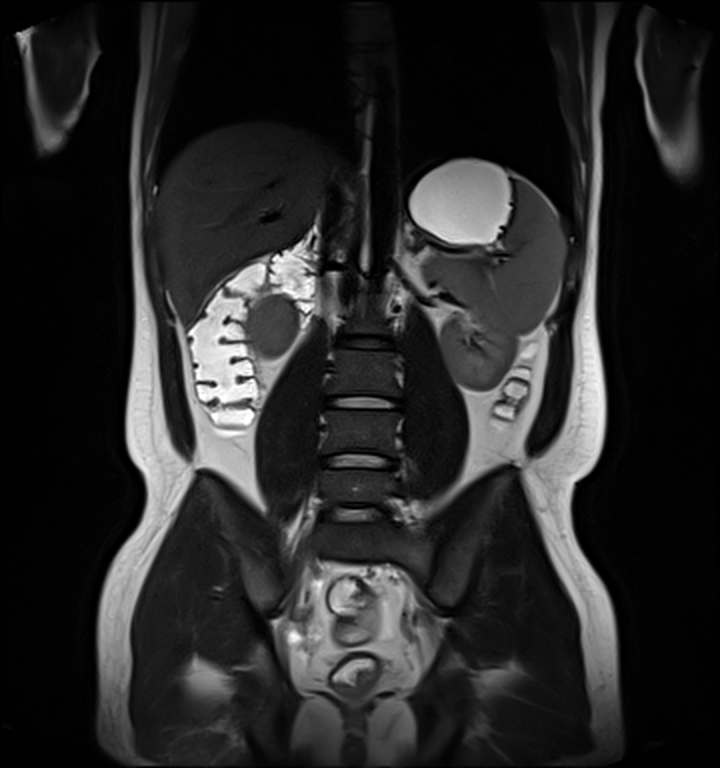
Coronal T2-weighted MRI of the abdomen and pelvis (MR enterography).
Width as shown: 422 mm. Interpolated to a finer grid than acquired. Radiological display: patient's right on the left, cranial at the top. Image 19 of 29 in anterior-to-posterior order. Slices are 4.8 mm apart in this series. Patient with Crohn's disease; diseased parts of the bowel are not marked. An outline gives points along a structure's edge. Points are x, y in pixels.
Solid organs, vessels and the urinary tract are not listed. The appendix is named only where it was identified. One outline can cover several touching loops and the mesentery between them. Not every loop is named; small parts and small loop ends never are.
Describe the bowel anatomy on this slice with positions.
The stomach is seen at outline (454, 156) (493, 160) (513, 178) (515, 213) (505, 233) (493, 245) (452, 247) (418, 229) (408, 217) (406, 194) (418, 176).
The duodenum occupies outline (312, 224) (317, 224) (321, 232) (319, 259) (315, 264) (317, 287) (321, 290) (321, 311) (308, 319) (305, 327) (300, 327) (298, 310) (292, 300) (272, 293) (266, 287) (264, 264) (274, 252) (295, 242).
The ascending colon lies at outline (252, 262) (263, 262) (265, 266) (263, 287) (243, 322) (245, 343) (259, 382) (259, 399) (255, 402) (253, 423) (241, 433) (226, 437) (210, 423) (194, 393) (186, 330) (200, 317) (214, 290).
Descending colon: outline (528, 342) (535, 344) (535, 355) (529, 364) (529, 397) (511, 423) (496, 427) (490, 417) (490, 408) (500, 397) (506, 372) (516, 363) (522, 346).
The sigmoid colon lies in 2 separate regions: outline (344, 574) (359, 576) (373, 592) (373, 603) (364, 605) (357, 613) (336, 617) (328, 611) (324, 596) (328, 584); outline (378, 602) (389, 602) (393, 610) (393, 635) (385, 641) (378, 639).
The rectum appears in 2 parts: outline (352, 652) (377, 656) (381, 671) (363, 697) (348, 699) (328, 685) (328, 674); outline (364, 606) (375, 608) (375, 635) (355, 647) (336, 643) (332, 637) (336, 618) (357, 614).